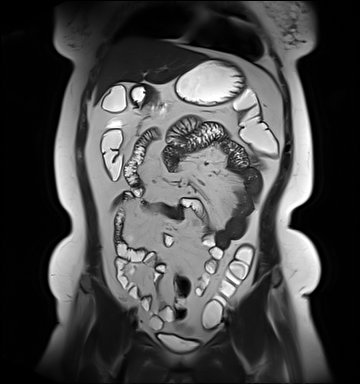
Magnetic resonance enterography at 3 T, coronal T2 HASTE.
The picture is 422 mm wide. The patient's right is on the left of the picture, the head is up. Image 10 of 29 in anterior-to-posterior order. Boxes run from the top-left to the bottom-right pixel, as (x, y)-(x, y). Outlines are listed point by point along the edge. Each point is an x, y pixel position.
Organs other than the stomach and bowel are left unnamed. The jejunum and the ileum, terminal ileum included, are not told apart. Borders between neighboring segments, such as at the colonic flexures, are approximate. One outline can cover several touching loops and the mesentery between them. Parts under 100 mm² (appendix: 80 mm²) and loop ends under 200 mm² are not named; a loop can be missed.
The stomach appears in 2 parts: box (129, 83)-(158, 108); box (173, 58)-(246, 106).
The small intestine appears in 4 parts: outline (184, 114) (197, 115) (203, 120) (218, 121) (231, 135) (230, 138) (243, 146) (248, 155) (256, 155) (268, 167) (266, 171) (261, 172) (263, 192) (255, 205) (253, 212) (247, 217) (249, 220) (248, 230) (241, 238) (233, 240) (224, 251) (225, 254) (218, 263) (218, 269) (211, 276) (209, 285) (202, 296) (196, 295) (194, 290) (200, 282) (197, 279) (198, 277) (205, 271) (204, 263) (210, 257) (210, 254) (208, 252) (209, 248) (201, 242) (205, 227) (191, 208) (185, 210) (185, 218) (180, 222) (163, 214) (145, 210) (140, 205) (137, 197) (128, 200) (113, 211) (110, 211) (112, 201) (123, 190) (131, 189) (122, 172) (124, 164) (130, 157) (135, 142) (144, 130) (155, 126) (160, 130) (161, 137) (149, 143) (143, 162) (135, 170) (145, 184) (145, 193) (141, 196) (149, 202) (162, 201) (172, 206) (174, 206) (182, 197) (191, 196) (198, 198) (206, 207) (211, 226) (216, 231) (224, 227) (236, 203) (234, 193) (236, 190) (243, 189) (243, 182) (229, 168) (224, 167) (225, 155) (220, 150) (220, 147) (214, 142) (196, 152) (189, 152) (183, 157) (177, 169) (173, 172) (165, 169) (160, 158) (160, 153) (166, 144) (164, 138) (167, 131); outline (118, 209) (122, 209) (124, 211) (125, 220) (122, 228) (122, 236) (128, 244) (128, 246) (135, 249) (144, 246) (148, 251) (155, 251) (161, 261) (166, 265) (166, 271) (158, 284) (157, 292) (154, 289) (154, 270) (152, 268) (143, 263) (137, 262) (137, 266) (133, 274) (131, 275) (128, 272) (130, 264) (123, 268) (123, 272) (126, 275) (129, 282) (134, 282) (143, 295) (146, 295) (148, 293) (152, 295) (151, 308) (149, 310) (145, 310) (139, 305) (137, 299) (130, 297) (127, 292) (117, 282) (115, 277) (113, 261) (117, 255) (113, 246) (112, 220); box (148, 305)-(175, 331); box (162, 232)-(174, 247).
Transverse colon, 3 separate parts: box (100, 118)-(124, 181); box (101, 83)-(127, 112); outline (246, 86) (253, 89) (258, 96) (258, 99) (250, 107) (242, 111) (237, 111) (233, 108) (232, 103) (234, 99) (245, 89).
The descending colon lies at outline (258, 100) (262, 104) (261, 120) (268, 123) (269, 130) (279, 142) (278, 157) (267, 157) (263, 154) (254, 153) (250, 146) (242, 141) (238, 134) (240, 126) (237, 123) (237, 119) (239, 113) (253, 106).
Sigmoid colon, 2 separate parts: box (173, 273)-(191, 319); outline (242, 243) (250, 243) (255, 249) (249, 273) (245, 280) (240, 283) (234, 294) (227, 300) (219, 326) (210, 331) (204, 331) (200, 321) (203, 307) (217, 290) (220, 280) (223, 278) (223, 269) (232, 259) (234, 252).